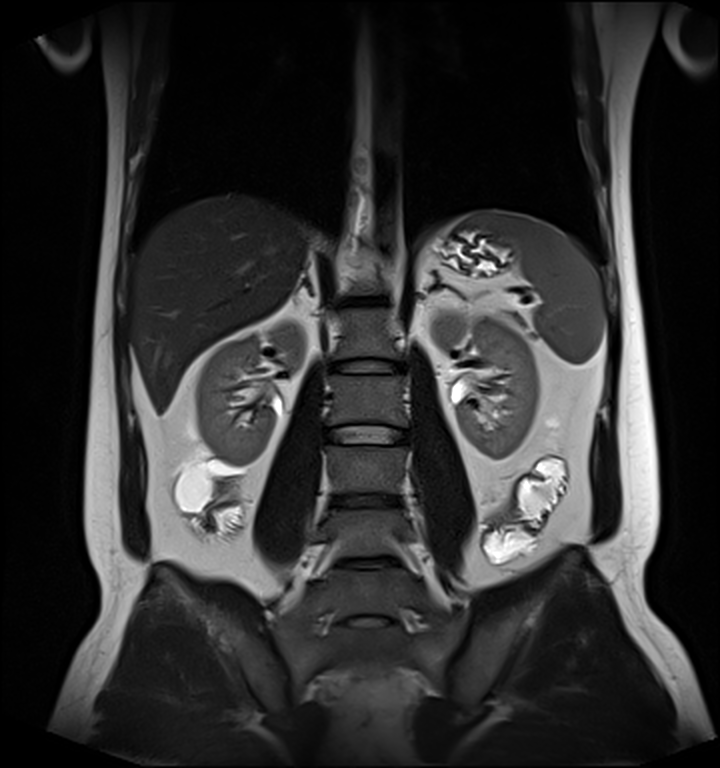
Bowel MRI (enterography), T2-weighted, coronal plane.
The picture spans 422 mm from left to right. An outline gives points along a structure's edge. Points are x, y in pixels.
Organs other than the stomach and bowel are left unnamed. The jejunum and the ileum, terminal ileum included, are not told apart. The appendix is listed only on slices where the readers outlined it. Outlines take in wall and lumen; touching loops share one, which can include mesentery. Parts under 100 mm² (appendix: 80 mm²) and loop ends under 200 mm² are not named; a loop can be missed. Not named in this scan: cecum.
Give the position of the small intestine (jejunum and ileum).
Outline (232, 492) (239, 492) (243, 506) (241, 535) (227, 543) (198, 543) (194, 534) (186, 529) (184, 520) (203, 512) (216, 499) (214, 496) (227, 496).
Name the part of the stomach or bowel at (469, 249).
Stomach.
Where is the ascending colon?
Outline (198, 444) (203, 444) (224, 462) (243, 468) (245, 473) (239, 480) (237, 491) (214, 495) (215, 499) (203, 511) (182, 517) (172, 509) (176, 507) (172, 501) (172, 482) (178, 464).
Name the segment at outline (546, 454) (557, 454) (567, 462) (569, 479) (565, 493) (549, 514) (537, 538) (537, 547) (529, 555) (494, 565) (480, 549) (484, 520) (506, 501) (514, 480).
Descending colon.
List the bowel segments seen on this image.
Seen on this image: the stomach to the left of the midline, the small intestine (jejunum and ileum) to the right of the midline, the ascending colon to the right of the midline and the descending colon to the left of the midline.